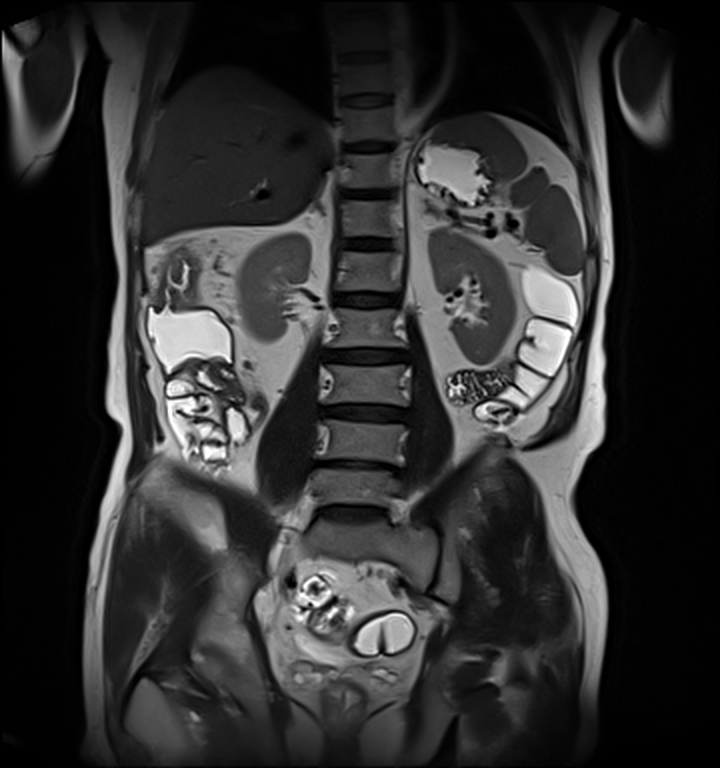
Coronal T2-weighted MRI of the abdomen and pelvis (MR enterography).
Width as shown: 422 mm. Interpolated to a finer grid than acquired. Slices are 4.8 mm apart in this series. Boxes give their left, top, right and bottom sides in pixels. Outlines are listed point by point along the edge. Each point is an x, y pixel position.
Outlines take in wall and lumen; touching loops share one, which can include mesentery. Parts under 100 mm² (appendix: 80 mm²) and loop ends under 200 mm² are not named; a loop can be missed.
{"stomach": "box left=414, top=138, right=493, bottom=209", "small intestine (jejunum and ileum)": "outline (182, 370) (187, 370) (211, 398) (213, 413) (209, 417) (214, 422) (222, 423) (226, 406) (239, 408) (249, 420) (251, 437) (241, 445) (229, 444) (229, 469) (221, 475) (214, 477) (207, 471) (198, 471) (193, 457) (184, 461) (166, 423) (164, 382); outline (212, 356) (219, 356) (229, 362) (245, 386) (243, 391) (240, 389) (239, 393) (230, 393) (227, 387) (222, 387) (206, 375) (208, 370) (204, 364); outline (310, 574) (329, 574) (333, 580) (333, 597) (322, 603) (319, 609) (314, 609) (305, 623) (296, 623) (290, 609) (290, 596); outline (454, 368) (473, 368) (478, 372) (501, 368) (507, 372) (511, 383) (474, 399) (465, 409) (452, 409) (442, 401) (440, 382)", "appendix": "box left=250, top=392, right=267, bottom=427", "cecum": "outline (168, 354) (175, 354) (180, 358) (199, 354) (204, 360) (209, 358) (203, 364) (203, 371) (209, 381) (214, 386) (221, 386) (232, 396) (245, 392) (247, 403) (226, 403) (220, 407) (216, 403) (216, 394) (207, 387) (202, 387) (194, 374) (187, 369) (176, 371) (164, 379) (160, 373) (160, 366) (156, 363) (156, 356)", "ascending colon": "outline (176, 248) (185, 248) (201, 260) (199, 303) (215, 310) (233, 330) (235, 367) (219, 355) (207, 359) (199, 353) (187, 357) (175, 353) (154, 355) (154, 346) (144, 329) (146, 306) (154, 305) (158, 268)", "descending colon": "outline (530, 264) (553, 272) (575, 288) (579, 302) (577, 329) (567, 357) (545, 395) (516, 415) (509, 425) (484, 423) (472, 415) (472, 408) (514, 381) (510, 360) (514, 346) (524, 337) (524, 322) (530, 317) (520, 297) (518, 270)", "sigmoid colon": "box left=306, top=594, right=417, bottom=659", "rectum": "box left=322, top=676, right=367, bottom=711"}